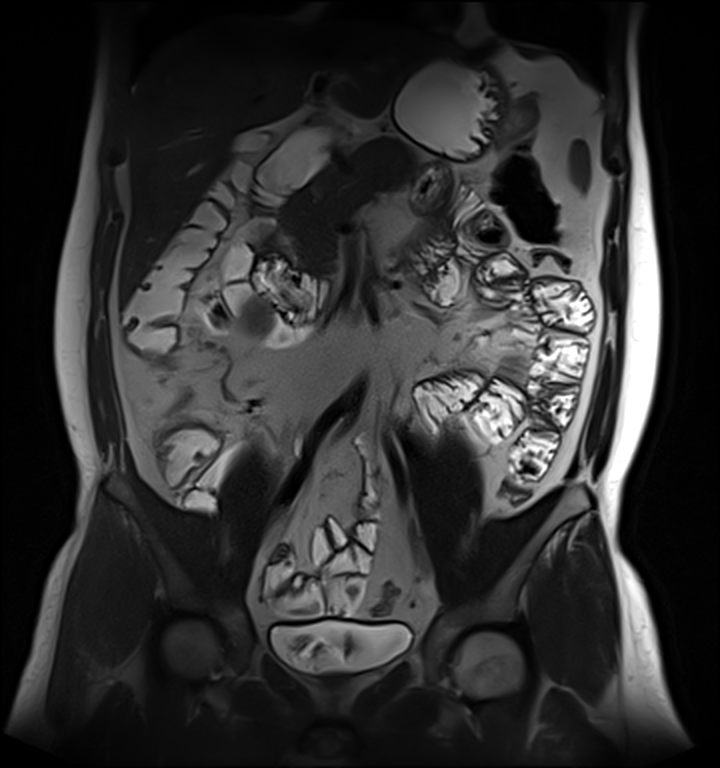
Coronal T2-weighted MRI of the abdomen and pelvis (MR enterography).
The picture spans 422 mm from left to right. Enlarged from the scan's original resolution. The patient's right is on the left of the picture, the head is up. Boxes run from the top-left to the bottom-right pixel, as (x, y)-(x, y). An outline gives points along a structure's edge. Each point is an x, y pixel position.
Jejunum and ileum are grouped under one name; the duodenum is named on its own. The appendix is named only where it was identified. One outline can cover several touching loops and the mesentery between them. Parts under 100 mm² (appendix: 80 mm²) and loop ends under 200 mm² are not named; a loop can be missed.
Seen on this image: the stomach on the left side, the duodenum on both sides, the small bowel on both sides, the cecum on the right side, the ascending colon on the right side, the transverse colon on the right side, the descending colon on the left side and the sigmoid colon.
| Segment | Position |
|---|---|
| stomach | box (390, 56)-(509, 163) |
| duodenum | outline (314, 116) (331, 116) (332, 124) (347, 126) (351, 143) (336, 145) (329, 163) (275, 211) (260, 213) (248, 209) (246, 202) (256, 164) (288, 132); box (254, 240)-(331, 323); outline (440, 222) (453, 224) (453, 251) (430, 267) (419, 281) (390, 277) (382, 265) (384, 258) (395, 256) (418, 232); box (412, 162)-(449, 215) |
| small bowel | outline (242, 436) (247, 437) (231, 458) (227, 473) (223, 474) (219, 484) (217, 509) (213, 513) (200, 513) (180, 507) (174, 499) (174, 492) (187, 490) (222, 450) (223, 458) (230, 444); outline (252, 218) (271, 218) (277, 224) (275, 233) (262, 241) (253, 254) (255, 289) (263, 292) (286, 320) (296, 324) (315, 322) (315, 331) (299, 345) (272, 349) (245, 321) (234, 321) (225, 333) (212, 333) (200, 319) (194, 294) (218, 285) (218, 264) (228, 238); outline (364, 432) (369, 453) (381, 468) (381, 477) (373, 480) (379, 494) (379, 539) (369, 574) (371, 591) (381, 592) (381, 599) (369, 610) (371, 617) (363, 619) (298, 621) (282, 617) (260, 599) (262, 568) (274, 546) (287, 542) (293, 548) (295, 567) (300, 572) (313, 572) (312, 530) (326, 516) (333, 516) (344, 528) (358, 519) (356, 500) (364, 470) (368, 469) (358, 447) (358, 438); outline (438, 162) (447, 164) (465, 180) (503, 220) (509, 234) (509, 251) (532, 276) (575, 278) (595, 306) (595, 325) (589, 334) (589, 359) (577, 409) (563, 432) (561, 447) (549, 471) (539, 481) (520, 485) (508, 475) (508, 450) (513, 437) (490, 445) (457, 419) (450, 419) (434, 435) (420, 423) (410, 397) (416, 382) (450, 370) (479, 370) (491, 376) (500, 368) (507, 368) (511, 377) (521, 382) (532, 357) (529, 343) (513, 347) (476, 345) (476, 334) (507, 328) (508, 316) (503, 311) (488, 311) (473, 293) (462, 293) (451, 307) (438, 307) (420, 291) (420, 280) (428, 270) (456, 247) (451, 221) (440, 221) (420, 231) (422, 216) (440, 211) (442, 192) (450, 183) (448, 168) |
| cecum | outline (184, 422) (203, 422) (213, 428) (212, 432) (221, 432) (225, 447) (212, 453) (172, 489) (156, 467) (154, 444) (164, 430) |
| ascending colon | outline (218, 182) (233, 186) (237, 199) (231, 221) (215, 253) (189, 288) (187, 305) (177, 322) (179, 343) (169, 361) (162, 363) (126, 345) (122, 337) (128, 325) (124, 306) (154, 260) |
| transverse colon | box (228, 162)-(251, 199) |
| descending colon | outline (532, 90) (539, 92) (541, 99) (535, 139) (529, 147) (539, 160) (545, 187) (561, 206) (561, 241) (557, 249) (571, 258) (569, 271) (549, 257) (534, 265) (530, 257) (532, 246) (516, 235) (502, 208) (488, 195) (490, 174) (498, 163) (496, 142) (506, 110) (510, 102) |
| sigmoid colon | outline (386, 580) (391, 580) (401, 593) (393, 604) (393, 611) (374, 621) (370, 610) (382, 599) (382, 584); outline (506, 476) (518, 486) (529, 488) (533, 495) (515, 507) (498, 497) (498, 486) |